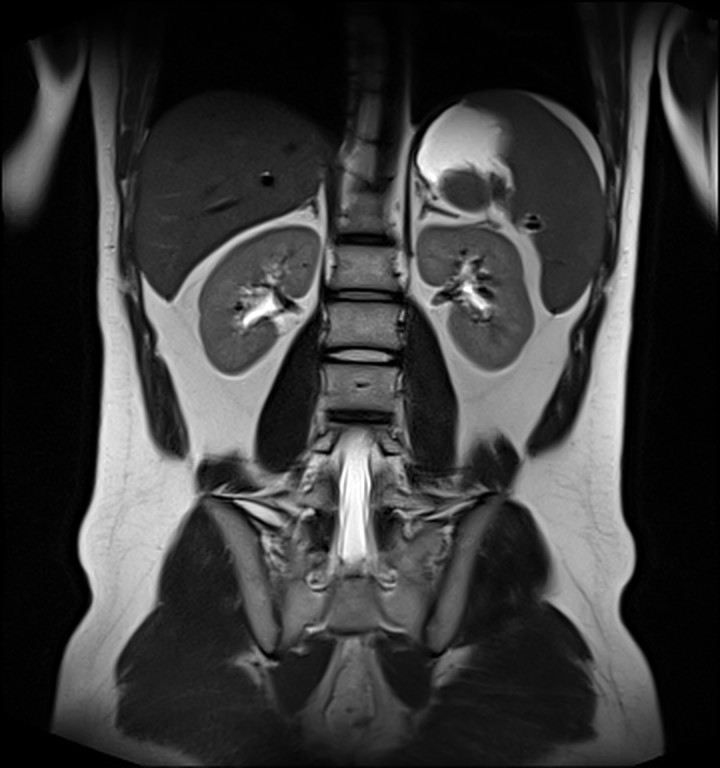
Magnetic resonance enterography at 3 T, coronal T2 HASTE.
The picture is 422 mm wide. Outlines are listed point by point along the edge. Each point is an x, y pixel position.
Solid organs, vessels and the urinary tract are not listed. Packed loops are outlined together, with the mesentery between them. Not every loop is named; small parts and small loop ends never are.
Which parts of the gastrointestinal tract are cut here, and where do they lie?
The slice passes through the stomach on the left side and the rectum.
The stomach occupies outline 454,100 463,100 466,106 479,108 501,122 497,159 505,164 505,169 482,173 479,167 452,167 441,174 439,191 430,193 414,165 414,136 434,112.
The rectum is seen at outline 348,660 363,662 367,668 381,716 381,729 363,745 338,741 324,717 326,696.